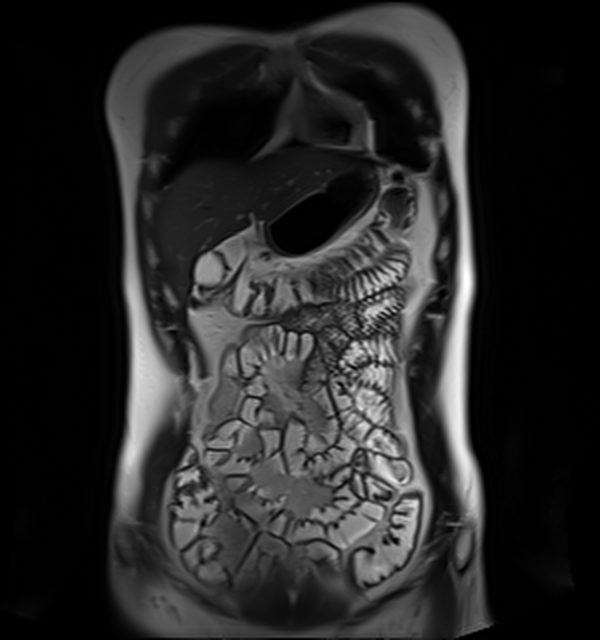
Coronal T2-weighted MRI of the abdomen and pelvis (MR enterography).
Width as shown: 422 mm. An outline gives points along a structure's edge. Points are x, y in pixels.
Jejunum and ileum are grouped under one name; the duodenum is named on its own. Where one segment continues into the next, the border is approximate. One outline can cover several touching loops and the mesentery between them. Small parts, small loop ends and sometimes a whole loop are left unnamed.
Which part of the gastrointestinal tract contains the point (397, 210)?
Transverse colon.
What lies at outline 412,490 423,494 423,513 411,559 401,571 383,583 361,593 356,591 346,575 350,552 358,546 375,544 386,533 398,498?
Sigmoid colon.
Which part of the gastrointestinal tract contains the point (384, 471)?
Jejunum/ileum.
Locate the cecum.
Outline 188,444 195,446 201,456 203,475 207,480 203,489 174,483 182,450.
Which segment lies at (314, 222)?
Stomach.
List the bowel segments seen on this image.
Seen on this image: the stomach, the jejunum/ileum on both sides of the midline, the cecum on the patient's right, the ascending colon on the patient's right, the transverse colon on both sides of the midline and the sigmoid colon on the patient's left.